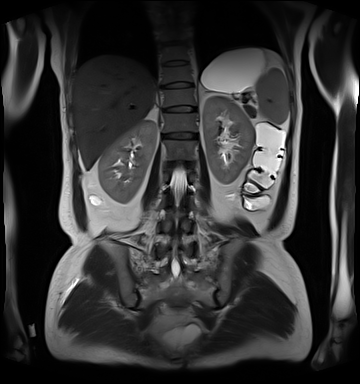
MR enterography, coronal T2-weighted HASTE.
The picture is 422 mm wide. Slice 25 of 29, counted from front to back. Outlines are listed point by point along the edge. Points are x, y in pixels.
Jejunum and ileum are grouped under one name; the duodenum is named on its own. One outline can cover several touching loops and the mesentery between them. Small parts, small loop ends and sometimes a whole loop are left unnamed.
This slice shows the stomach to the left of the midline, the descending colon to the left of the midline and the rectum.
Gastrointestinal tract on this slice:
- Stomach: outline (243, 46) (261, 47) (264, 49) (267, 57) (266, 70) (254, 86) (240, 94) (225, 94) (205, 89) (199, 81) (201, 70) (221, 52)
- Descending colon: outline (259, 121) (268, 121) (283, 129) (286, 132) (286, 144) (275, 181) (271, 187) (264, 191) (271, 197) (270, 204) (264, 210) (248, 211) (241, 204) (240, 189) (245, 179) (246, 171) (251, 166) (252, 154) (256, 147) (255, 124)
- Rectum: outline (189, 322) (195, 322) (200, 326) (200, 335) (179, 353) (171, 351) (163, 340) (164, 333)